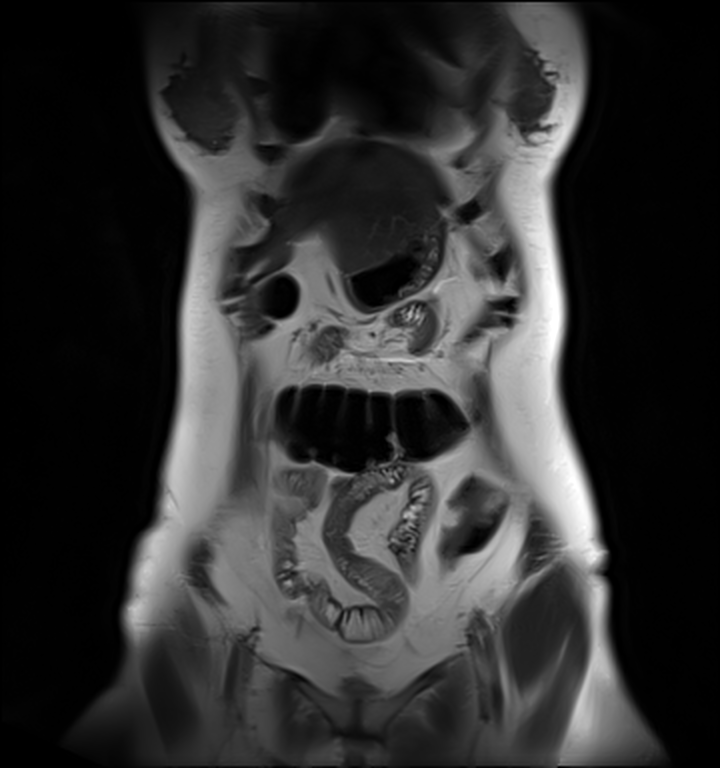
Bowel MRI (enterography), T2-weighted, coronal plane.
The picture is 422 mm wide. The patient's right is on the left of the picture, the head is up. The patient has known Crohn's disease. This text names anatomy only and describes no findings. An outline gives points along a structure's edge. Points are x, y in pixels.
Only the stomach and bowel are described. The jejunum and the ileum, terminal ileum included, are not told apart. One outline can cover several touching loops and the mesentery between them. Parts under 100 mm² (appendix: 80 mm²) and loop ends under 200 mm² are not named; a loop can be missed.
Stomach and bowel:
- Stomach: outline 430,222 439,222 445,234 443,261 435,277 417,293 381,311 364,313 356,309 344,291 344,280 405,250
- Small intestine: outline 380,464 386,468 417,466 427,472 437,490 437,505 419,546 421,577 413,585 405,584 409,592 407,615 383,639 348,643 312,615 303,597 286,597 274,579 272,518 286,499 276,489 274,480 282,470 290,468 321,470 328,480 351,478 356,472, excluding the area inside outline 404,482 407,482 407,501 385,538 387,549 403,576 400,577 383,563 358,553 348,532 356,512 364,504 376,494 395,490 and outline 326,488 329,505 321,524 323,545 335,571 373,603 342,605 325,579 304,577 298,569 294,545 296,524 320,505; outline 326,326 339,326 347,335 335,357 316,363 310,346; outline 414,300 429,302 439,322 431,349 421,357 410,355 406,349 408,330 392,327 386,321 396,308
- Transverse colon: outline 306,384 337,384 390,394 435,388 451,396 459,406 469,422 469,431 449,451 415,465 386,467 380,463 365,471 348,473 317,461 298,463 279,447 254,439 244,427 244,418 257,416 282,388; outline 274,274 291,274 301,288 295,313 283,321 264,317 254,301 254,286
- Descending colon: outline 470,476 499,490 507,502 503,519 493,537 481,551 471,555 450,531 460,527 462,514 446,503 448,496 458,491 460,482
- Sigmoid colon: outline 446,530 469,554 462,557 453,569 444,569 438,559 438,544